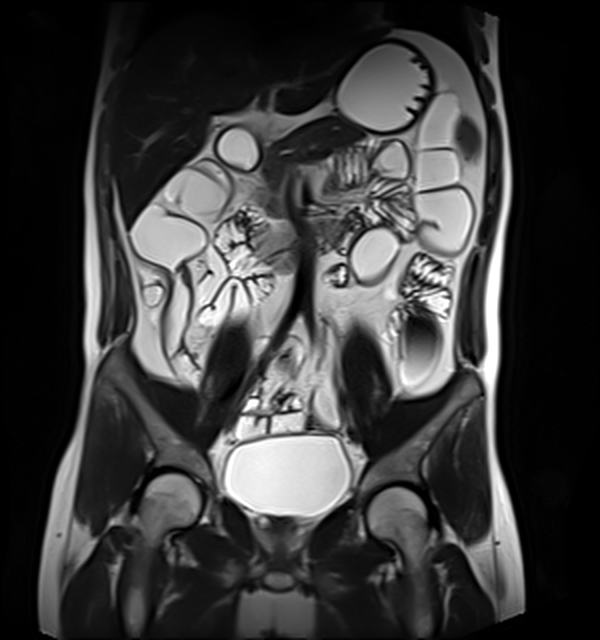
Coronal T2-weighted single-shot (HASTE) MR enterography.
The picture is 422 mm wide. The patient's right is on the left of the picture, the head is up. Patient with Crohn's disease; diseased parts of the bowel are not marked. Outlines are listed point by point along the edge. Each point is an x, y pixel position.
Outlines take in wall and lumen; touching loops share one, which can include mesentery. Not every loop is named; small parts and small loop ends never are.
Seen on this image: the stomach on both sides of the midline, the duodenum, the small intestine on both sides of the midline, the cecum to the right of the midline, the ascending colon to the right of the midline, the descending colon to the left of the midline and the sigmoid colon.
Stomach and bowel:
- Stomach: outline 238,122 249,126 263,144 263,163 253,173 228,169 212,155 210,144 214,134 222,126; outline 384,38 399,38 415,44 437,72 437,89 423,106 415,127 407,133 370,133 340,115 332,105 332,92 350,66
- Duodenum: outline 294,238 301,242 297,271 293,275 278,275 270,267 266,256 276,248 289,246; outline 346,216 355,216 355,221 349,226 345,237 329,253 320,257 314,249 316,230 328,220; outline 370,136 377,136 383,142 371,162 371,169 375,172 373,179 359,189 336,193 326,181 328,172 318,156 355,146 356,142
- Small intestine: outline 246,202 259,204 269,214 267,229 249,245 262,260 269,262 279,279 261,305 239,327 220,331 207,325 200,327 195,321 187,326 187,349 199,367 205,366 207,370 207,379 196,391 174,379 160,347 160,316 172,281 170,272 189,262 193,288 206,269 208,254 204,250 214,239 218,222; outline 258,380 263,384 259,397 268,404 276,386 281,386 282,392 291,390 305,394 301,409 315,418 323,435 304,435 303,431 274,433 238,445 232,439 234,418 248,386; outline 292,334 297,334 307,346 301,373 297,377 292,377 280,363 286,353 284,340; outline 392,136 403,138 409,146 409,191 417,226 415,241 406,245 385,219 370,221 351,240 347,255 336,253 338,244 344,241 358,216 332,217 310,229 306,223 306,208 312,196 302,183 302,172 310,162 319,162 325,172 325,181 336,194 359,190 374,179 374,156 378,150 382,153 384,142; outline 414,250 421,250 434,260 451,258 457,264 451,278 453,309 449,319 440,327 434,323 430,312 418,303 409,312 401,337 390,341 384,339 378,330 384,316 404,299 396,288
- Cecum: outline 136,260 143,260 169,276 167,291 157,309 146,309 142,305 136,275 138,270 134,267
- Ascending colon: outline 200,156 211,156 216,164 229,170 233,180 231,193 213,230 213,239 205,249 179,269 158,269 138,259 128,249 130,226 168,176
- Descending colon: outline 450,88 463,104 455,128 455,153 463,183 475,208 471,235 455,257 436,255 422,247 410,191 412,146 416,141 418,118 436,92 447,92
- Sigmoid colon: outline 322,312 331,318 337,338 337,385 343,398 343,429 339,433 324,433 316,418 306,409 322,347; outline 376,222 395,230 405,244 389,275 371,289 362,289 353,279 341,289 326,285 322,274 332,264 347,260 352,240; outline 420,304 443,334 443,355 431,379 423,387 414,389 398,383 398,340 408,316